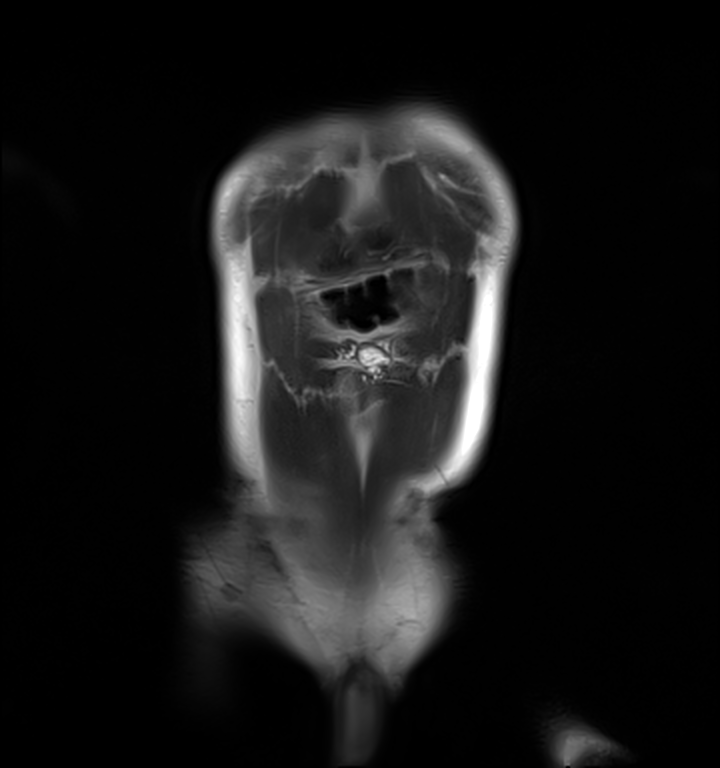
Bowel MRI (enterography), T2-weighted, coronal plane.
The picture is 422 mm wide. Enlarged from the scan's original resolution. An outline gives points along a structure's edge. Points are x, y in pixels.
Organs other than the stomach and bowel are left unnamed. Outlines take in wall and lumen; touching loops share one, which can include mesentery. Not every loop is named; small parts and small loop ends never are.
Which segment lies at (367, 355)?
Jejunum/ileum.
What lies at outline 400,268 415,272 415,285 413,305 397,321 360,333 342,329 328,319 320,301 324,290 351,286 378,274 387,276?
Transverse colon.
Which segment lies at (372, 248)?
Stomach.
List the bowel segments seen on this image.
Seen on this image: the stomach, the jejunum/ileum on both sides of the midline and the transverse colon.